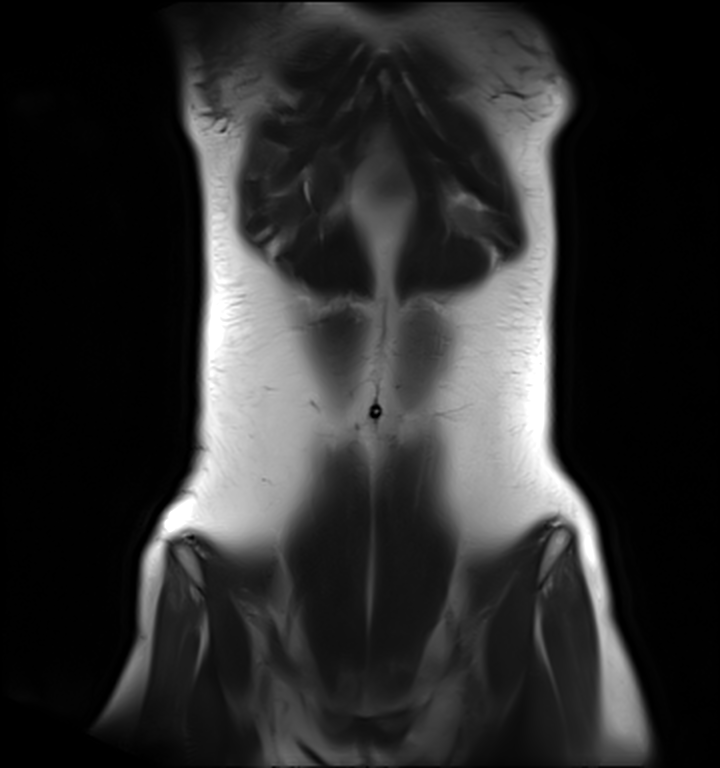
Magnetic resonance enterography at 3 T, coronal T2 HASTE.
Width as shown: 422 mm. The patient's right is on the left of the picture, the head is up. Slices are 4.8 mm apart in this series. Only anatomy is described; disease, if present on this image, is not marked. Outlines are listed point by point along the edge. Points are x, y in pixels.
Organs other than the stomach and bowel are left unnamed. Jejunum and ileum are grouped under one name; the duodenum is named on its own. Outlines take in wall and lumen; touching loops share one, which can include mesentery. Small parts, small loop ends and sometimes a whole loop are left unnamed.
The stomach is seen at outline 396,164 409,166 411,185 393,197 378,197 374,193 374,182 384,170.